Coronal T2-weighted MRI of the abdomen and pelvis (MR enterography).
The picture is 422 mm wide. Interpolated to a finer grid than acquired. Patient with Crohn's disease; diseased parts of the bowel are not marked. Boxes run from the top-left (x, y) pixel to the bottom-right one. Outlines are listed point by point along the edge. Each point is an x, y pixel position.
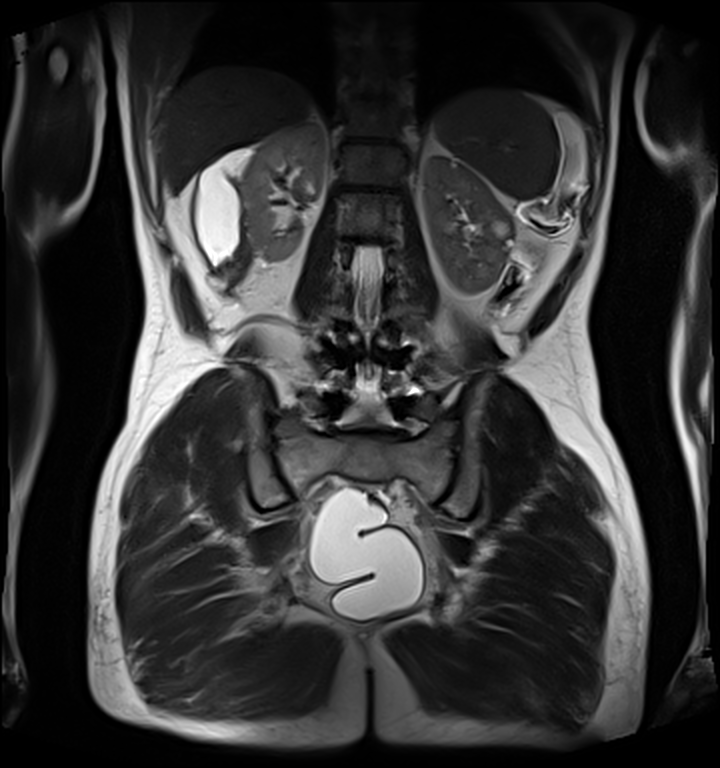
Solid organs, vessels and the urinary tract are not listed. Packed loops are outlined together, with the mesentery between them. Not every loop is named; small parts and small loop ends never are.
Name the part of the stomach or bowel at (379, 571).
Rectum.
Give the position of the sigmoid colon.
Outline 342,486 359,486 370,492 385,494 389,500 387,504 389,513 365,503 354,503 353,501 328,503 316,513 320,504 334,490.
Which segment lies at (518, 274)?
Descending colon.
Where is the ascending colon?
Box (190, 148) to (251, 295).
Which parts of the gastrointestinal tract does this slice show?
The slice passes through the ascending colon on the right side, the descending colon on the left side, the sigmoid colon and the rectum.